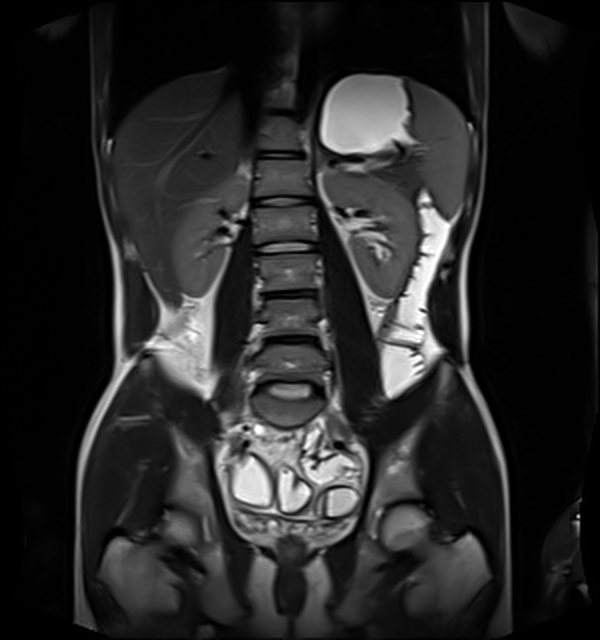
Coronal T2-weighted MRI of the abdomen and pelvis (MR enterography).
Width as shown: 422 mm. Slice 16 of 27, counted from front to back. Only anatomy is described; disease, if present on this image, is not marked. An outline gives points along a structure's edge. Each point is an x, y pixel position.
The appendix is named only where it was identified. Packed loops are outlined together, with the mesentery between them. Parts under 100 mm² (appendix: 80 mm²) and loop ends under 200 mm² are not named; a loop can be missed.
The slice passes through the stomach on the patient's left, the small intestine, the descending colon on the patient's left, the sigmoid colon on both sides of the midline and the rectum.
The stomach occupies outline (360, 70) (389, 72) (405, 80) (413, 100) (411, 133) (415, 145) (391, 157) (336, 155) (320, 145) (318, 110) (324, 92) (340, 76).
The small intestine lies at outline (314, 420) (323, 426) (329, 443) (336, 450) (349, 454) (359, 464) (357, 475) (338, 477) (323, 485) (316, 485) (304, 475) (298, 456) (304, 451) (302, 436).
The descending colon occupies outline (420, 188) (431, 192) (435, 205) (441, 215) (449, 220) (451, 227) (443, 255) (427, 290) (425, 339) (421, 344) (421, 353) (425, 358) (423, 375) (409, 389) (395, 397) (388, 397) (384, 393) (380, 375) (378, 330) (386, 317) (388, 306) (402, 291) (416, 257) (420, 230) (414, 209) (414, 194).
The sigmoid colon appears in 2 parts: outline (242, 452) (255, 452) (272, 470) (282, 464) (291, 466) (298, 476) (307, 480) (313, 486) (313, 497) (307, 509) (299, 515) (284, 515) (275, 503) (263, 509) (238, 503) (228, 491) (226, 466) (232, 456); outline (338, 484) (355, 488) (359, 492) (359, 505) (351, 515) (337, 521) (318, 517) (314, 513) (318, 494) (324, 488).
The rectum is seen at outline (284, 536) (297, 536) (305, 542) (305, 553) (299, 559) (284, 561) (278, 555) (276, 544).